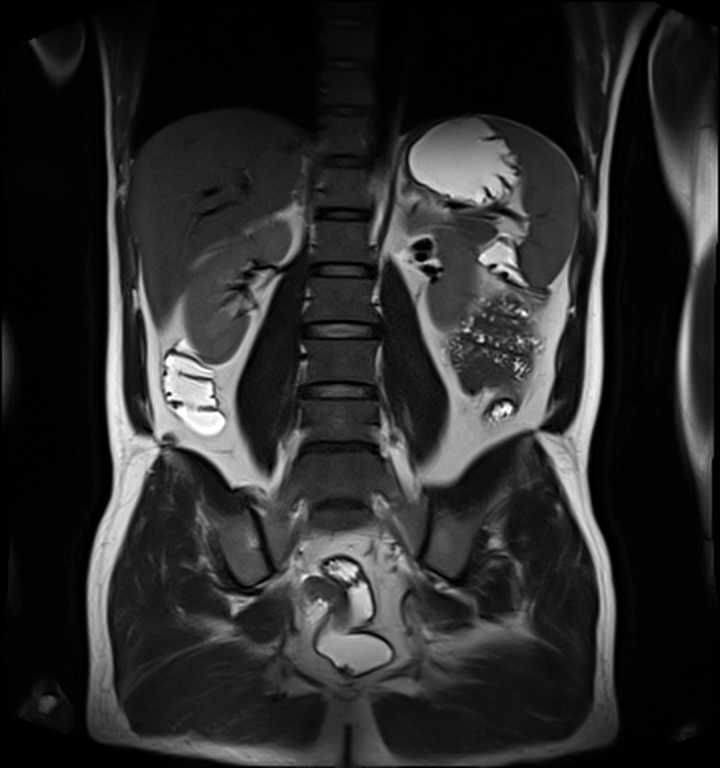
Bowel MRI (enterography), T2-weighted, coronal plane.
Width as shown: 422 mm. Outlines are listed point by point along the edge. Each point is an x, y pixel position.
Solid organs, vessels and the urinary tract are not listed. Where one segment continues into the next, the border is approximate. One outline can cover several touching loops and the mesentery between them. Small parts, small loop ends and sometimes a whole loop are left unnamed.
Bowel segments:
- Stomach: outline (454, 114) (479, 114) (515, 150) (519, 183) (505, 199) (491, 205) (456, 203) (428, 191) (406, 175) (408, 144) (430, 124)
- Jejunum/ileum: outline (498, 292) (521, 296) (531, 312) (541, 349) (521, 389) (509, 393) (486, 389) (470, 397) (460, 389) (456, 370) (446, 355) (446, 344) (478, 302)
- Ascending colon: outline (180, 338) (187, 338) (199, 359) (213, 370) (219, 409) (227, 418) (219, 435) (204, 437) (194, 433) (162, 399) (160, 358)
- Descending colon: outline (500, 234) (515, 242) (519, 271) (529, 287) (532, 290) (545, 288) (549, 292) (549, 301) (535, 313) (528, 309) (513, 287) (488, 273) (478, 263) (478, 252); outline (514, 390) (521, 390) (523, 394) (515, 415) (495, 425) (484, 423) (482, 412) (488, 402)
- Sigmoid colon: outline (334, 554) (347, 554) (357, 560) (369, 579) (358, 577) (348, 581) (342, 593) (318, 567) (322, 560)
- Rectum: outline (358, 578) (369, 580) (375, 598) (375, 617) (369, 629) (393, 644) (395, 659) (381, 669) (352, 679) (314, 651) (312, 636) (330, 608) (346, 599) (346, 584)